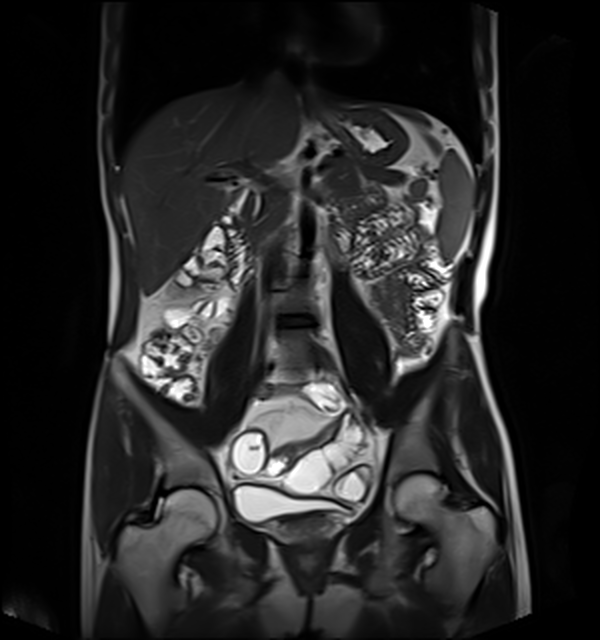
Coronal T2-weighted MRI of the abdomen and pelvis (MR enterography).
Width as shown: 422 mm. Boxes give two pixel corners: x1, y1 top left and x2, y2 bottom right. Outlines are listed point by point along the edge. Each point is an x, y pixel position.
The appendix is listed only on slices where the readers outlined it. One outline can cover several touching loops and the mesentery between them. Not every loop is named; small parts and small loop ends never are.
Stomach: box x1=332 y1=108 x2=411 y2=165.
The duodenum lies at outline 238,186 247,186 253,190 257,201 261,202 261,215 255,221 250,217 250,199 241,225 247,230 253,244 257,256 257,273 239,291 234,291 224,277 224,234 216,224 220,214 230,203 232,192.
The small intestine (jejunum and ileum) appears in 3 parts: box x1=182 y1=324 x2=205 y2=343; outline 314,380 327,380 337,386 365,434 363,447 345,469 334,473 325,485 309,495 286,491 277,479 264,475 261,469 255,473 234,471 228,461 228,444 236,432 252,428 263,430 271,454 284,444 311,440 326,424 336,419 316,409 298,393 304,382; outline 346,184 360,188 377,184 385,190 392,204 407,204 413,210 415,227 426,238 437,240 443,257 453,266 451,277 443,286 445,295 437,310 429,343 417,353 398,349 380,310 370,299 370,282 362,281 352,273 346,256 336,245 336,198.
Cecum: outline 142,344 159,348 163,352 161,363 164,370 185,372 195,378 197,391 193,399 172,401 146,383 138,367.
The ascending colon appears in 2 parts: outline 160,328 177,330 193,346 193,353 183,371 164,369 164,352 159,347 144,343 150,332; outline 212,226 215,226 215,235 211,238 207,251 210,256 219,256 225,262 219,287 207,295 195,289 172,293 170,280 202,245.
Transverse colon, 2 separate parts: outline 218,298 225,298 229,304 225,313 217,317 214,315 205,321 188,321 181,329 166,327 164,312 168,308 191,306 196,300; outline 216,226 223,234 221,257 219,255 210,255 210,252 208,251 208,246 212,243 212,238 216,235.
Descending colon, 2 separate parts: outline 432,340 433,347 429,350 431,355 425,363 416,363 403,373 396,373 398,354 419,356; outline 420,178 431,182 431,189 425,195 431,196 439,206 439,225 433,237 424,235 416,227 414,208 406,199 412,182.
The sigmoid colon lies at box x1=332 y1=464 x2=373 y2=503.